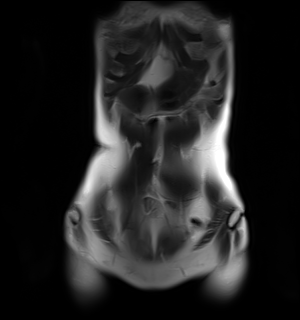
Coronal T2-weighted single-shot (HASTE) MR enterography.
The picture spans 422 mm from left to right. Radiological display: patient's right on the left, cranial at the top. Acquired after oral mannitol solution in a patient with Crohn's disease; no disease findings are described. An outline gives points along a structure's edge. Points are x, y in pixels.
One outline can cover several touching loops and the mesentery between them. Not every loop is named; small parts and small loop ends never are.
Seen on this image: the stomach on both sides of the midline and the small intestine.
{"stomach": "outline 201,62 206,62 208,64 208,70 204,75 198,90 179,108 174,110 140,113 133,111 127,106 126,102 128,94 133,88 142,86 149,91 154,91 162,84 174,77 182,78 189,75 194,69 199,66", "small intestine": "outline 146,198 150,198 156,201 156,206 148,210 145,205"}